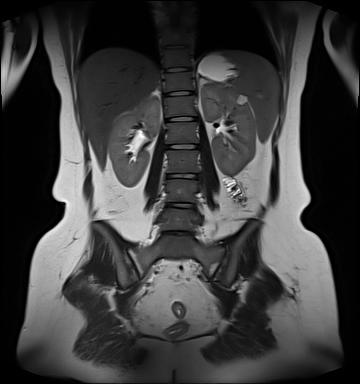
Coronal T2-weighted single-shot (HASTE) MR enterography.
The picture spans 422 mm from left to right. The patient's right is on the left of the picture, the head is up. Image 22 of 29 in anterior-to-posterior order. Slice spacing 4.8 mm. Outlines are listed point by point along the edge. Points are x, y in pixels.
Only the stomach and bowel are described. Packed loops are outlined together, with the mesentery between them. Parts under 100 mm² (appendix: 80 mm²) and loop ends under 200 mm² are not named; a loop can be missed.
The slice passes through the stomach on the patient's left, the jejunum/ileum on the patient's left and the rectum.
Stomach: outline 210,52 220,52 224,56 231,57 235,62 233,69 239,74 236,77 232,76 225,83 203,79 197,73 198,63.
Jejunum/ileum: outline 223,177 231,177 237,182 245,198 245,203 242,207 238,201 235,202 227,195 227,192 223,187.
The rectum appears in 2 parts: outline 179,321 184,321 189,325 188,329 182,335 178,337 171,337 163,334 164,330; outline 174,301 182,302 186,309 182,318 176,317 171,310 171,306.